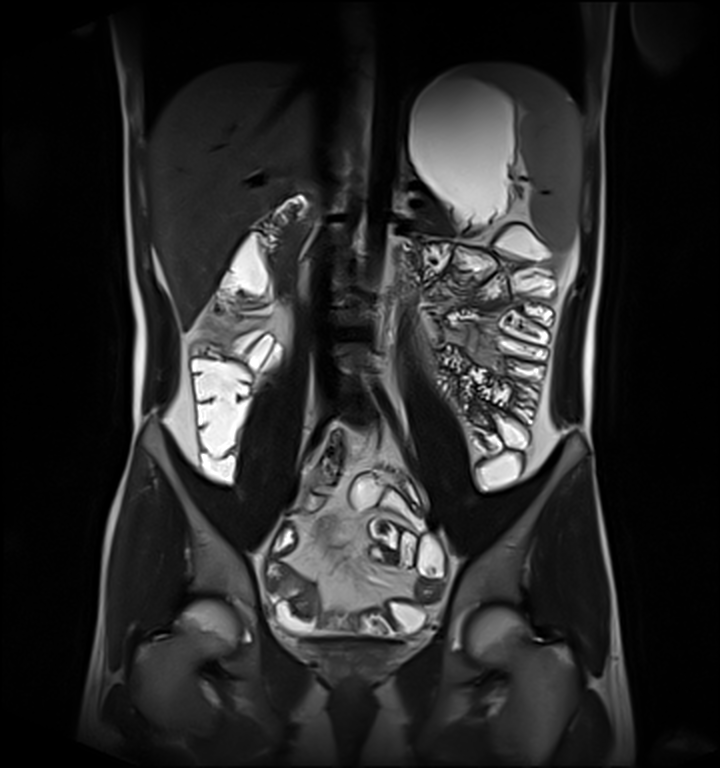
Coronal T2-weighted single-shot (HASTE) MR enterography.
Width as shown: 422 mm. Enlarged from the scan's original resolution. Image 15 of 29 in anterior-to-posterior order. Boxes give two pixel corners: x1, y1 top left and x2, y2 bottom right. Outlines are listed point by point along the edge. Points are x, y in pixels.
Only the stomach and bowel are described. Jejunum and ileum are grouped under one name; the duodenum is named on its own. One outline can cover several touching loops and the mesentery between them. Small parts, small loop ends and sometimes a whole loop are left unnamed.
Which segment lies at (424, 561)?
Small intestine.
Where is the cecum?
Box x1=198 y1=454 x2=237 y2=483.
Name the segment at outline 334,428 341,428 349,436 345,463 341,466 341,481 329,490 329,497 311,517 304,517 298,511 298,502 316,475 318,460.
Sigmoid colon.
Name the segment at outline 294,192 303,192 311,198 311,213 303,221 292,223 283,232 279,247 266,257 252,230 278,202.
Duodenum.
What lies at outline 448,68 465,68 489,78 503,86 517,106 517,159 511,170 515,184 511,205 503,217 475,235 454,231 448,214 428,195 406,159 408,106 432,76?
Stomach.
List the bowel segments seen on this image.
This slice shows the stomach to the left of the midline, the duodenum on both sides of the midline, the small intestine on both sides of the midline, the cecum to the right of the midline, the ascending colon to the right of the midline, the transverse colon on both sides of the midline and the sigmoid colon.